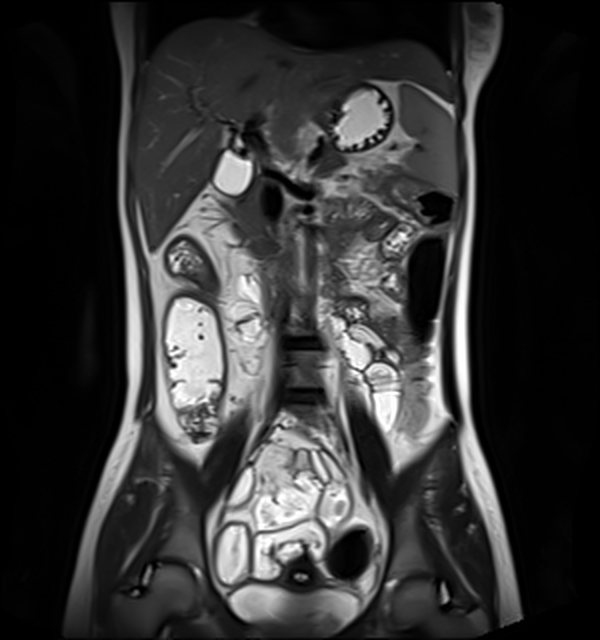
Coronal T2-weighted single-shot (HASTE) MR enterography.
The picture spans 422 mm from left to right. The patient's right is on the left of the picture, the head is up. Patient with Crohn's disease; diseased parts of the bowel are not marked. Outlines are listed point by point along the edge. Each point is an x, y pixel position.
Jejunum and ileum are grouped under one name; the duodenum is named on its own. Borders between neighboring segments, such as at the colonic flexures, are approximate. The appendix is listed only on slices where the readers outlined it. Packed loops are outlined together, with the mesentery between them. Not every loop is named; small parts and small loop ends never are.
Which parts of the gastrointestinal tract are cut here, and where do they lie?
The slice passes through the stomach, the duodenum on the right side, the small intestine on both sides, the cecum on the right side, the ascending colon on the right side, the transverse colon on the right side, the descending colon on the left side and the sigmoid colon.
The stomach lies at outline 358,84 373,84 389,98 393,106 393,125 387,137 375,147 344,153 334,147 324,124 330,119 330,110 342,94.
The duodenum is seen at outline 224,148 239,152 255,164 253,183 241,197 226,197 210,183 214,160.
The small intestine lies in 4 separate regions: outline 302,446 327,446 333,452 351,492 347,517 329,530 323,559 314,561 304,553 286,563 273,579 256,579 252,575 233,587 224,585 216,579 212,567 212,546 220,528 230,520 239,520 253,536 256,522 252,508 256,500 262,494 273,494 292,483 288,462 292,450; outline 248,460 253,462 255,470 253,495 245,505 232,509 226,505 226,496; outline 248,272 255,272 261,282 259,315 263,326 261,335 251,343 238,337 228,315 230,306 240,299 236,280 240,274; outline 384,168 393,168 415,182 421,194 417,200 417,213 425,226 405,258 407,299 403,319 417,359 405,366 401,405 389,431 378,425 364,398 346,385 346,360 338,349 330,325 334,302 352,294 367,298 380,312 400,311 400,306 378,287 381,273 363,281 348,281 344,262 339,255 330,253 330,234 332,226 340,219 340,200 363,196 380,208 384,207 373,193 364,189 366,176.
The cecum is seen at outline 210,402 217,404 217,431 205,441 194,443 178,425 176,414.
Ascending colon: outline 212,270 219,280 215,307 221,318 227,350 225,395 219,401 194,405 176,413 168,399 166,360 162,351 164,308 176,292 195,290 200,282 210,277.
The transverse colon occupies outline 184,234 193,236 213,264 209,277 199,283 190,283 185,277 172,277 164,269 166,244.
The descending colon appears in 2 parts: outline 426,234 439,234 445,238 447,261 437,302 437,315 433,320 431,337 425,342 431,351 423,354 423,361 433,364 421,376 431,380 421,394 425,400 425,421 415,435 402,435 400,422 406,415 408,370 420,357 420,348 406,315 406,268 412,248; outline 426,192 447,194 453,206 449,221 432,225 422,217 418,202.
The sigmoid colon lies at outline 356,524 367,526 373,534 371,563 359,579 340,581 326,569 324,554 336,536.